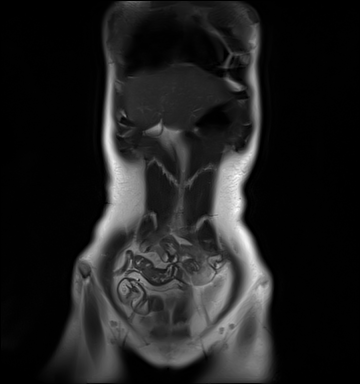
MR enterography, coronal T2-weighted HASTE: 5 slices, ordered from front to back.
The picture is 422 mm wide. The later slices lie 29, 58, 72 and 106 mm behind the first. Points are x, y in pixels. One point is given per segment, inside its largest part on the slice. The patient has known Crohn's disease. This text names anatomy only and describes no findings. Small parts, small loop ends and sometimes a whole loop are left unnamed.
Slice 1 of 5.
Stomach (215, 120), small intestine (133, 275), appendix (129, 254), sigmoid colon (211, 292).
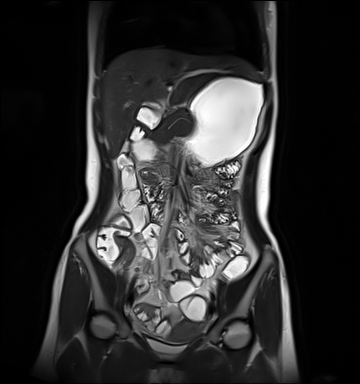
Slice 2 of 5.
Stomach (226, 109), duodenum (146, 116), small intestine (192, 289), cecum (108, 248), ascending colon (118, 224), transverse colon (130, 196), sigmoid colon (195, 307).
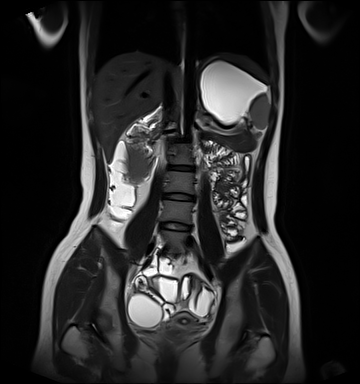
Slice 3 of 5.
Stomach (226, 91), duodenum (135, 137), small intestine (242, 215), ascending colon (122, 193), transverse colon (245, 180), sigmoid colon (191, 292).
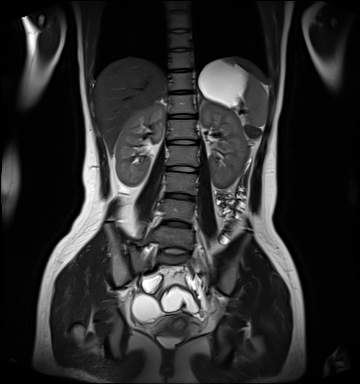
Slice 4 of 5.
Stomach (219, 81), small intestine (226, 210), ascending colon (123, 192), descending colon (241, 193), sigmoid colon (173, 299), rectum (168, 340).
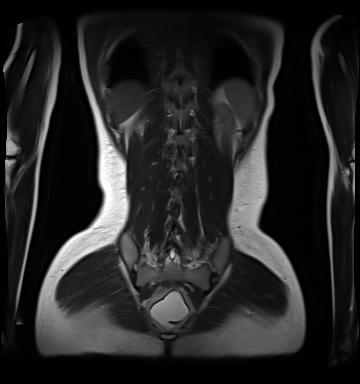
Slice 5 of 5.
Rectum (168, 311).
In order along the tract: stomach on slices 1, 2, 3 and 4; duodenum on slices 2 and 3; small intestine on slices 1, 2, 3 and 4; appendix on slice 1; cecum on slice 2; ascending colon on slices 2, 3 and 4; transverse colon on slices 2 and 3; descending colon on slice 4; sigmoid colon on slices 1, 2, 3 and 4; rectum on slices 4 and 5.